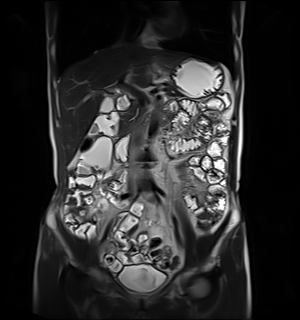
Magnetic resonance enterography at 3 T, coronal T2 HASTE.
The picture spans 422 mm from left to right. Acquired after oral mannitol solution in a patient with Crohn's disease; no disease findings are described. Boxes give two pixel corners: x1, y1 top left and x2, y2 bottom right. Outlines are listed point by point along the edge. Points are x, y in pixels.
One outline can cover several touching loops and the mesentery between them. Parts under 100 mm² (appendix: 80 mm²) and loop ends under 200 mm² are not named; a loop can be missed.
Seen on this image: the stomach on the left side, the duodenum on both sides, the small intestine on both sides, the cecum on the right side, the ascending colon on the right side, the transverse colon on the right side, the descending colon on the left side and the sigmoid colon.
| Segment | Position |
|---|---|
| stomach | box x1=170 y1=58 x2=224 y2=98 |
| duodenum | box x1=113 y1=133 x2=131 y2=162; box x1=114 y1=94 x2=132 y2=111; outline 169,98 178,98 179,109 169,118 167,126 161,127 155,120 152,119 145,126 144,121 148,114 156,109 158,109 |
| small intestine | outline 122,170 126,170 127,175 126,181 121,189 120,197 126,199 130,203 139,201 144,205 137,228 131,236 135,237 140,232 145,231 148,235 149,249 161,248 165,245 169,246 171,254 168,268 159,269 147,263 125,265 118,272 113,272 108,268 103,262 103,256 106,252 112,249 110,243 112,240 112,229 116,223 117,214 121,210 112,204 110,204 105,210 97,213 97,236 93,239 81,238 75,235 64,223 64,205 69,205 73,210 79,209 83,204 84,196 89,195 92,192 95,194 103,180 115,177, excluding the area inside outline 95,202 95,209 93,212 92,212 89,215 89,209 90,208 90,206 92,205; outline 213,94 215,94 219,99 224,102 222,106 224,110 221,113 221,119 229,127 229,137 227,145 222,153 222,156 225,160 225,208 222,216 211,227 206,223 203,223 199,220 197,221 196,216 186,206 183,200 183,193 188,192 195,195 202,202 208,184 198,180 193,175 191,175 186,181 183,181 179,178 176,167 190,155 188,153 173,153 168,147 167,141 171,135 168,132 171,126 171,119 180,109 179,98 187,97 191,99 204,100, excluding the area inside outline 177,132 182,132 181,133 175,133 176,133 |
| cecum | outline 81,196 83,196 82,204 77,209 73,209 69,204 65,204 64,202 65,197 |
| ascending colon | box x1=65 y1=161 x2=97 y2=196; outline 92,123 96,124 101,134 95,139 92,146 89,149 82,151 80,150 81,145 84,138 88,133 |
| transverse colon | outline 112,111 117,112 119,117 118,131 111,138 112,164 110,169 112,171 112,175 105,179 99,179 90,165 87,165 81,160 77,161 80,151 85,152 89,150 96,139 102,134 100,128 96,123 93,122 96,116 99,113 109,113 |
| descending colon | outline 218,92 222,92 225,94 228,93 230,95 230,106 226,110 223,108 223,106 225,104 224,100 219,98 216,95 |
| sigmoid colon | box x1=149 y1=237 x2=162 y2=249; box x1=169 y1=255 x2=179 y2=269; outline 198,221 199,221 203,224 208,225 211,228 211,229 209,231 207,231 204,229 202,229 197,222 |